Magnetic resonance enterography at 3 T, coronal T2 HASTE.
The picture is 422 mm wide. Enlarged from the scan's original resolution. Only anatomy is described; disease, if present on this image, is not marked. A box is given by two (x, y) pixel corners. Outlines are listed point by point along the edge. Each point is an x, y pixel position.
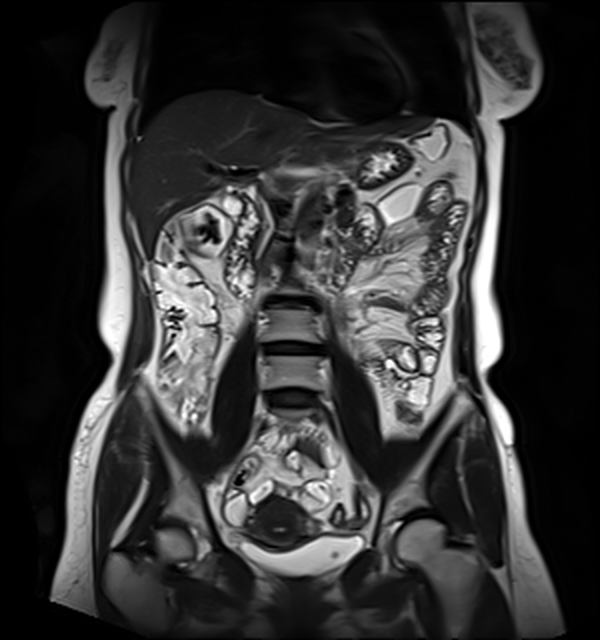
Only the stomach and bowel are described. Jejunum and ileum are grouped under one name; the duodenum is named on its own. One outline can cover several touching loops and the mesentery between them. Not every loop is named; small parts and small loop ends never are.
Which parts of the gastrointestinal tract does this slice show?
This slice shows the stomach, the duodenum on both sides of the midline, the jejunum/ileum on both sides of the midline, the cecum on the patient's right, the ascending colon on the patient's right, the transverse colon on the patient's left and the sigmoid colon on the patient's left.
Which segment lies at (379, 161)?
Stomach.
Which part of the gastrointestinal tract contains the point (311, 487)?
Jejunum/ileum.
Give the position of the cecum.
Box (158, 356)-(219, 427).
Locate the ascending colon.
Box (148, 202)-(235, 359).
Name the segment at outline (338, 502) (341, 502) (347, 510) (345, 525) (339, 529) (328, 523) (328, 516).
Sigmoid colon.
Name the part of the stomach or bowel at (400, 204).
Transverse colon.